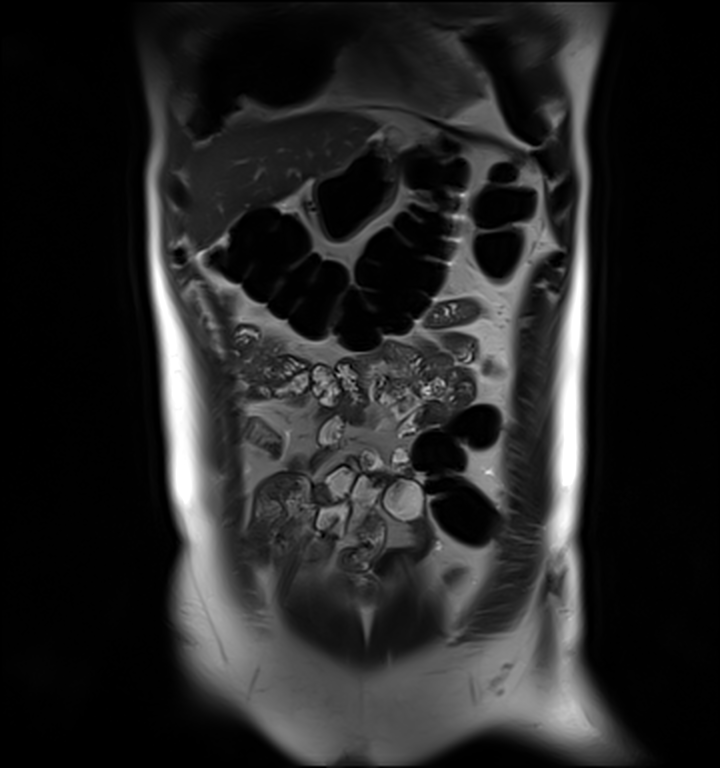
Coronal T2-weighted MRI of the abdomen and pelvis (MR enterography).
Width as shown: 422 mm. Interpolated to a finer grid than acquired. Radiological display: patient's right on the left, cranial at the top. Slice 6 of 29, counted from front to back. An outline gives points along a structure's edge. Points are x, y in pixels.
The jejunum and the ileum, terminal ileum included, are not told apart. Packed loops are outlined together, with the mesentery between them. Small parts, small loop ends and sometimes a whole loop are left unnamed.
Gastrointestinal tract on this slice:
- Stomach: outline 370,142 383,142 401,152 397,197 357,235 343,243 332,243 306,215 304,202 310,199 310,188 320,174 345,164
- Small intestine (jejunum and ileum): outline 466,296 477,298 487,312 469,325 451,328 479,340 479,357 473,364 477,397 439,427 420,431 411,444 411,465 427,482 425,491 431,510 427,517 435,534 431,551 423,559 380,577 373,593 362,593 338,563 338,554 358,543 356,528 364,512 356,507 347,531 327,557 310,559 298,551 291,557 276,559 250,531 252,494 264,478 281,470 292,456 309,458 318,449 318,404 313,397 301,405 279,397 244,399 240,395 238,368 224,345 226,330 232,324 255,324 264,336 277,338 286,352 310,362 335,364 340,358 373,350 386,338 411,342 421,336 435,342 442,332 422,325 428,310 436,302, excluding the area inside outline 372,402 381,406 395,422 397,445 391,453 384,457 371,447 362,449 328,469 323,477 314,479 324,460 340,447 346,426 361,426 366,421 366,410 and outline 380,510 392,520 397,520 409,528 413,536 411,545 384,549 388,526; outline 246,416 261,418 281,434 283,453 279,459 272,459 263,449 244,439 242,420
- Transverse colon: outline 440,136 457,140 469,160 471,179 463,196 464,208 468,198 484,185 488,168 502,158 517,158 521,162 519,181 539,194 539,209 523,230 523,255 507,283 492,285 472,267 472,228 468,227 449,262 441,289 411,329 382,339 373,349 350,351 333,335 319,341 298,335 283,319 252,301 237,283 206,265 206,252 226,243 230,226 246,210 271,206 297,214 311,234 313,251 341,262 351,272 364,242 408,201 400,171 402,152 416,144 431,144
- Sigmoid colon: outline 472,404 495,404 503,414 503,429 493,447 474,451 459,444 467,456 461,475 491,500 503,522 497,535 483,547 468,547 442,531 430,509 428,478 412,465 416,436 428,428 439,428 442,422